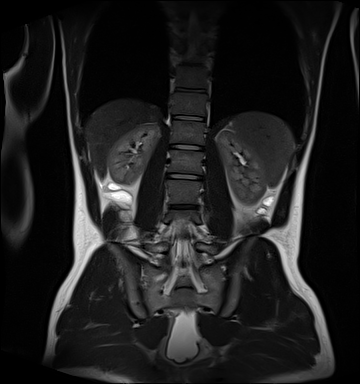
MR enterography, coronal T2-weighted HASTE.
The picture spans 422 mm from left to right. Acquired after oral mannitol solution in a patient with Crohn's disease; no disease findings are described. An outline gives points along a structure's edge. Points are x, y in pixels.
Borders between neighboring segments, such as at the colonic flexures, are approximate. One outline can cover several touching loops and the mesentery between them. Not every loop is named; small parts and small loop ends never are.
This slice shows the ascending colon to the right of the midline, the descending colon to the left of the midline and the rectum.
The ascending colon occupies outline 110,181 119,185 132,196 130,220 127,222 121,218 118,207 107,197 104,192 106,184.
The descending colon lies at outline 270,195 273,197 272,204 267,209 264,215 256,216 255,210 261,204 262,200.
The rectum occupies outline 182,310 191,310 196,314 197,327 201,336 200,351 193,360 183,364 176,364 166,358 164,351 173,319.